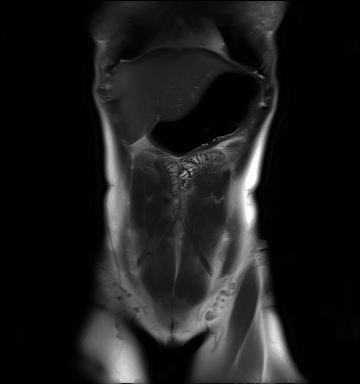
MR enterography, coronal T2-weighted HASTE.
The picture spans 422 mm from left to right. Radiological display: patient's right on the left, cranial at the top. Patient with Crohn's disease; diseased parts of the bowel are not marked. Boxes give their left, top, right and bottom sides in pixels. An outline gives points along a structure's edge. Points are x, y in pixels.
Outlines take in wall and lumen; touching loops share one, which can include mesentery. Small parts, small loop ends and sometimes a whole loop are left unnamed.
Seen on this image: the stomach on both sides of the midline and the small intestine (jejunum and ileum).
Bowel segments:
- Stomach: outline (226, 70) (242, 70) (258, 76) (261, 80) (260, 93) (254, 103) (254, 111) (242, 129) (210, 147) (184, 154) (175, 155) (153, 145) (148, 138) (148, 134) (153, 126) (161, 120) (176, 120) (184, 116) (197, 104) (211, 81)
- Small intestine (jejunum and ileum): outline (199, 151) (217, 151) (221, 154) (221, 157) (209, 165) (202, 166) (193, 176) (191, 184) (187, 189) (172, 192) (171, 183) (167, 173) (162, 167) (162, 162) (165, 160) (177, 162)